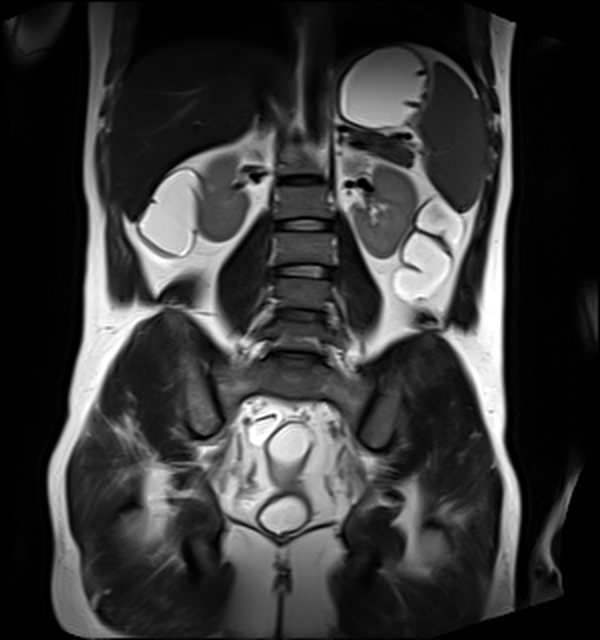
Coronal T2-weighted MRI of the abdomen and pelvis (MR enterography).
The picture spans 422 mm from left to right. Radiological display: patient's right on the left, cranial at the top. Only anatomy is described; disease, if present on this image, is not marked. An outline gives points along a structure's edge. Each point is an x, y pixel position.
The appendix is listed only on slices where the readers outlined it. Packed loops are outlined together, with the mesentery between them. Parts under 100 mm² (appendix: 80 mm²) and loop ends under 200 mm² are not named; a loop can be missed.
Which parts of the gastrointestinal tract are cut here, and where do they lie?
The slice passes through the stomach on the left side, the small intestine, the ascending colon on the right side, the descending colon on the left side, the sigmoid colon and the rectum.
The stomach lies at outline 390,42 409,44 427,60 431,87 417,123 403,135 352,131 336,115 336,80 356,56.
The small intestine lies at outline 250,404 257,404 262,410 277,408 281,412 279,425 263,445 250,443 246,434 236,425 236,420.
Ascending colon: outline 178,166 195,168 203,182 205,195 199,212 199,233 191,255 166,257 138,237 136,222 142,219 160,180.
The descending colon is seen at outline 434,194 453,206 462,218 467,218 467,225 449,277 425,305 410,309 396,301 390,289 390,276 398,263 402,240 414,221 418,206.
Sigmoid colon: outline 288,420 299,420 309,426 313,445 307,457 282,457 264,449 274,430.
The rectum is seen at outline 266,452 282,458 309,458 303,475 295,483 300,492 311,498 311,519 295,533 279,539 256,523 256,510 262,502 272,492 282,489 272,477.